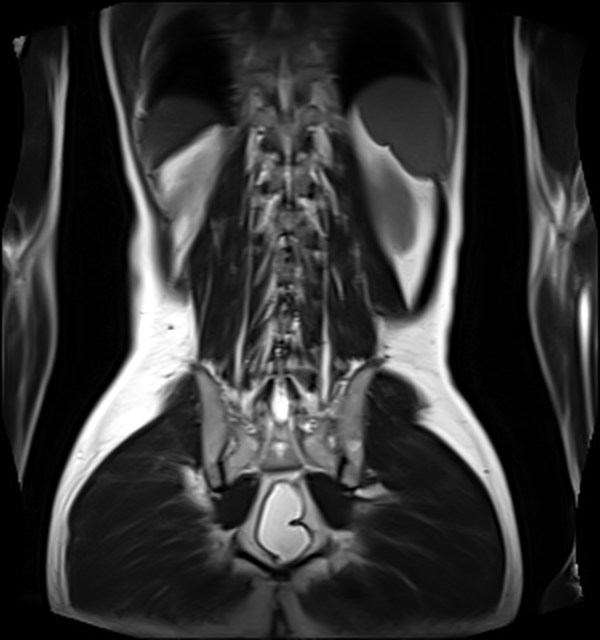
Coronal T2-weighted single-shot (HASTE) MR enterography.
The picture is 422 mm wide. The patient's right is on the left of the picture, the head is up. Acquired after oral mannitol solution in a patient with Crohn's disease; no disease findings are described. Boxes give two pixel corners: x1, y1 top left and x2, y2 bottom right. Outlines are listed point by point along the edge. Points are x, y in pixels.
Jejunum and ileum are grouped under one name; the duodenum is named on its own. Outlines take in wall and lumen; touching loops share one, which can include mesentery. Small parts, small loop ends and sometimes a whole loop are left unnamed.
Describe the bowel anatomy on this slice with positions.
This slice shows the rectum.
Rectum: box x1=254 y1=480 x2=313 y2=565.